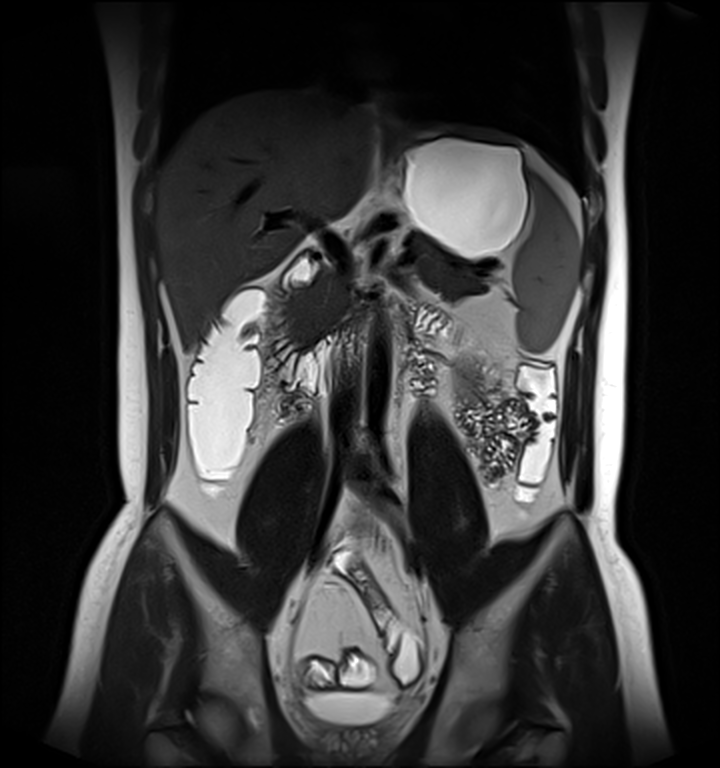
Coronal T2-weighted MRI of the abdomen and pelvis (MR enterography).
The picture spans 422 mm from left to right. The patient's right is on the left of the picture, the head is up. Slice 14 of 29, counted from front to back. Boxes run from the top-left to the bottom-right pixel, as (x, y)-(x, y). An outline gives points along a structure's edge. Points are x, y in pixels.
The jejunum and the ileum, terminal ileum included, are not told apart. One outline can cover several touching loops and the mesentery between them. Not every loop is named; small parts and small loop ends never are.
This slice shows the stomach on the left side, the duodenum on both sides, the small intestine (jejunum and ileum) on both sides, the ascending colon on the right side, the descending colon on the left side and the sigmoid colon.
The stomach occupies box (398, 134)-(531, 263).
The duodenum appears in 2 parts: outline (308, 246) (321, 254) (321, 271) (311, 285) (294, 293) (285, 304) (289, 331) (302, 348) (311, 346) (348, 318) (375, 312) (369, 320) (361, 355) (349, 367) (340, 365) (327, 391) (317, 397) (308, 397) (299, 387) (289, 393) (282, 391) (284, 380) (264, 367) (266, 344) (260, 333) (270, 290) (290, 260); box (386, 300)-(419, 327).
Small intestine (jejunum and ileum), 4 separate parts: outline (264, 376) (281, 384) (284, 394) (295, 390) (311, 398) (311, 409) (289, 425) (276, 427) (270, 411) (270, 398) (264, 393); box (294, 644)-(379, 691); box (404, 306)-(453, 395); box (454, 378)-(531, 489).
The ascending colon is seen at box (184, 286)-(267, 497).
The descending colon is seen at box (514, 358)-(559, 505).
The sigmoid colon lies at outline (342, 542) (347, 542) (365, 560) (391, 607) (425, 642) (425, 669) (411, 687) (398, 687) (388, 675) (386, 644) (374, 629) (364, 604) (339, 575) (330, 573) (330, 556).